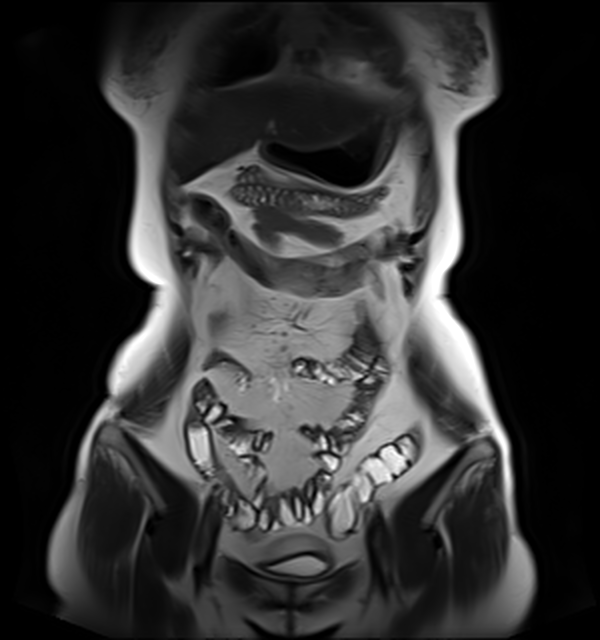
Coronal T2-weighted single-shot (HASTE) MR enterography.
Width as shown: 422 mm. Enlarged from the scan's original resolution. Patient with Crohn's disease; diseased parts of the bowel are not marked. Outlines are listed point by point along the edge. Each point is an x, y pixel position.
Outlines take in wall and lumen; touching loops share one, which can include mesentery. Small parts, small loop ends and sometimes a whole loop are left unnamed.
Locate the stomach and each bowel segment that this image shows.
The stomach is seen at outline 388,112 395,114 401,135 383,171 359,187 328,185 319,179 308,179 272,165 262,159 258,151 258,146 268,136 278,142 297,142 304,146 331,144 364,126 377,124.
Jejunum/ileum, 4 separate parts: outline 364,318 369,320 385,356 387,381 379,388 373,413 355,432 347,455 339,458 339,469 329,472 331,479 327,505 321,510 323,513 309,527 270,527 262,531 254,525 251,529 234,529 232,518 224,513 210,493 210,486 219,484 220,480 204,477 186,451 184,420 188,415 192,386 207,378 219,401 227,404 228,414 245,418 248,430 267,430 273,434 273,441 267,449 253,452 261,458 267,470 267,481 263,484 266,496 277,496 292,488 303,490 304,482 316,470 326,466 321,459 312,457 320,448 304,437 298,428 302,424 319,424 322,430 329,432 338,423 356,388 353,381 345,385 324,385 319,379 300,381 292,360 300,356 311,356 324,364 337,360 354,343 352,332 358,329, minus the area inside outline 204,418 213,424 217,437 234,454 241,456 239,463 251,474 255,486 251,501 236,489 234,482 220,467 214,453 214,434 208,424 202,421; outline 214,350 227,352 247,368 251,376 251,385 247,389 236,389 236,382 230,372 221,367 210,367 204,371 202,362; outline 252,164 261,166 270,180 311,182 336,194 357,194 380,182 389,184 391,191 383,198 381,209 365,217 342,221 323,213 297,216 339,228 343,237 331,247 320,247 297,233 285,231 277,232 279,245 268,247 250,229 256,221 250,215 254,206 228,195 240,183 236,179 242,173 238,166 247,168; outline 274,374 280,378 287,376 291,380 287,397 283,401 274,401 270,397 274,391 270,378.
Transverse colon: outline 192,192 213,198 229,214 233,227 250,244 266,252 275,252 280,258 323,256 384,226 391,228 391,237 381,255 365,262 363,283 345,295 308,297 295,291 268,289 254,283 216,236 194,221 188,205.
The sigmoid colon occupies outline 412,424 419,426 423,436 421,457 395,481 375,490 373,499 357,512 353,533 341,541 328,541 328,498 350,477 364,456 371,454 388,440 403,434.